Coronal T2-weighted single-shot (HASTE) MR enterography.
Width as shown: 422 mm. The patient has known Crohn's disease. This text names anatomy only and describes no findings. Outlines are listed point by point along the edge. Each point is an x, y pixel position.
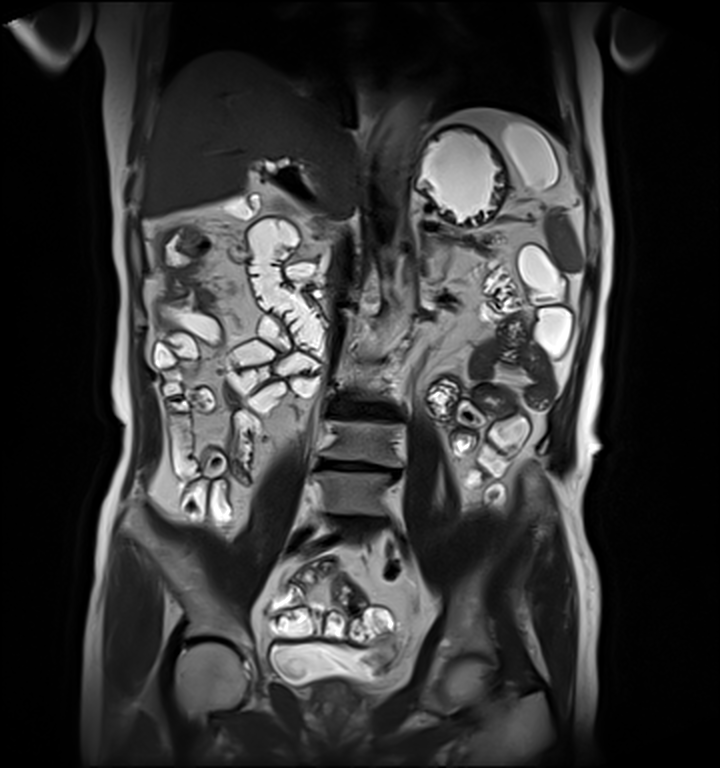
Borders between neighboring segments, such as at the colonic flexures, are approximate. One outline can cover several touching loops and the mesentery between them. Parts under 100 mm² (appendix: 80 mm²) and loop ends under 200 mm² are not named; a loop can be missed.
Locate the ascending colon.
Outline (178, 224) (187, 230) (179, 247) (203, 260) (199, 271) (191, 275) (215, 296) (209, 311) (223, 322) (223, 345) (210, 345) (183, 327) (166, 329) (163, 339) (154, 335) (154, 302) (166, 291) (166, 274) (158, 269) (154, 255) (154, 236).
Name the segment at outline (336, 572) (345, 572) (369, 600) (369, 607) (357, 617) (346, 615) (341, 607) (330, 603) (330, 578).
Sigmoid colon.
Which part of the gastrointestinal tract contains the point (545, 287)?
Descending colon.
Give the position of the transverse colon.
Outline (186, 222) (201, 226) (209, 234) (211, 249) (201, 257) (190, 255) (180, 247) (180, 240) (188, 233) (184, 227).
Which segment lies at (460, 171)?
Stomach.
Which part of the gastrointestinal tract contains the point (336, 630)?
Small intestine.
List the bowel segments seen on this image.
This slice shows the stomach on the patient's left, the duodenum, the small intestine on both sides of the midline, the ascending colon on the patient's right, the transverse colon on the patient's right, the descending colon on the patient's left and the sigmoid colon.